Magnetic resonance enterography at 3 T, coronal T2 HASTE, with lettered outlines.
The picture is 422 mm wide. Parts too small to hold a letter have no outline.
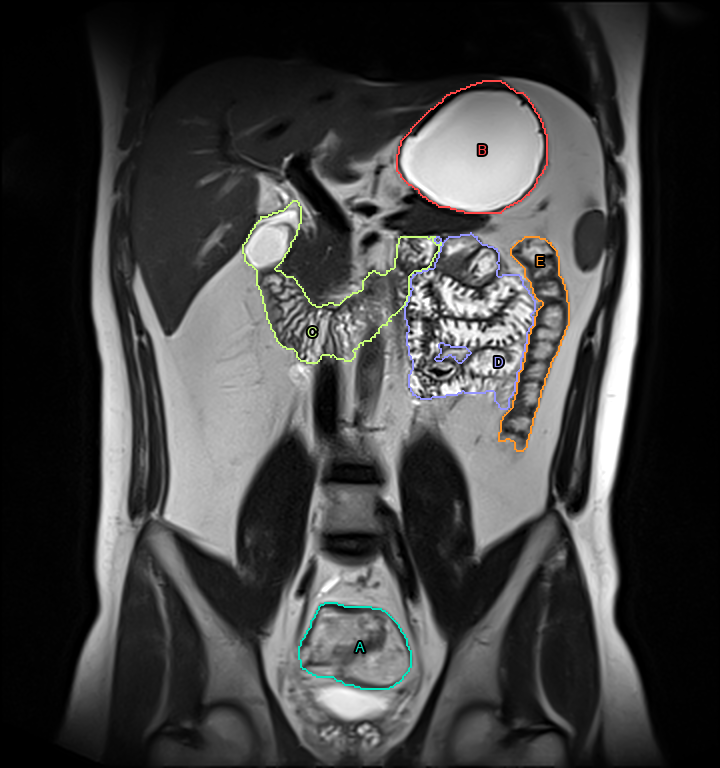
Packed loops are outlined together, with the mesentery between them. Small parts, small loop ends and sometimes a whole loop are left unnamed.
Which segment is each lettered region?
A: sigmoid colon
B: stomach
C: duodenum
D: small intestine (jejunum and ileum)
E: descending colon